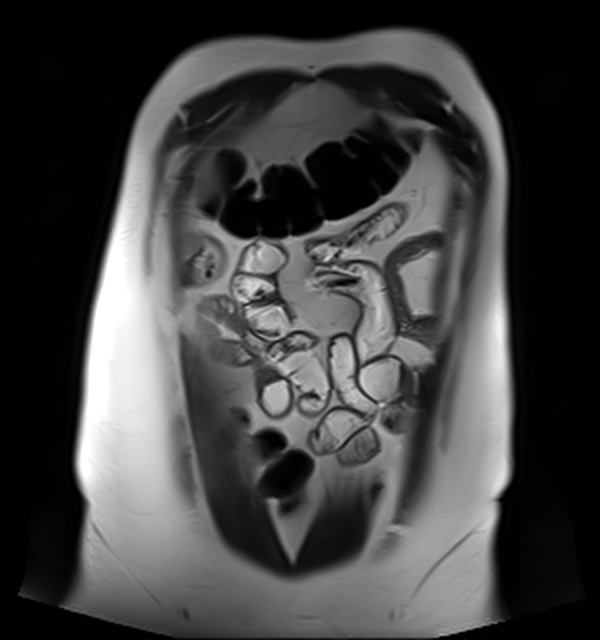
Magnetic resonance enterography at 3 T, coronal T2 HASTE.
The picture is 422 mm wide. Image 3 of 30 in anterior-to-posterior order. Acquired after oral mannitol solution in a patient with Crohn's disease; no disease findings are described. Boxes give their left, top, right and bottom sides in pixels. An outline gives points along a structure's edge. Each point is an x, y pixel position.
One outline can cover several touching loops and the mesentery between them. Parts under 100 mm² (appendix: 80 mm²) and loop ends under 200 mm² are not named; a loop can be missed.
The slice passes through the small intestine on both sides, the transverse colon on both sides and the sigmoid colon.
{"small intestine": "box left=186, top=236, right=227, bottom=285; outline (390, 202) (403, 202) (407, 206) (405, 223) (393, 235) (362, 245) (351, 257) (383, 266) (386, 256) (406, 238) (435, 234) (437, 245) (421, 257) (400, 265) (399, 275) (409, 311) (414, 316) (435, 316) (437, 331) (429, 349) (407, 337) (395, 340) (392, 354) (399, 356) (408, 366) (425, 368) (407, 429) (390, 433) (376, 423) (381, 442) (379, 453) (365, 463) (346, 467) (338, 463) (335, 453) (316, 455) (308, 449) (306, 436) (322, 417) (321, 413) (317, 417) (304, 417) (294, 405) (281, 419) (268, 417) (256, 401) (254, 368) (251, 365) (236, 367) (212, 357) (214, 322) (202, 315) (200, 302) (208, 296) (230, 293) (230, 276) (240, 252) (248, 244) (258, 238) (281, 244) (289, 254) (289, 261) (277, 274) (279, 293) (293, 314) (293, 329) (307, 330) (319, 338) (313, 353) (325, 364) (330, 336) (354, 329) (360, 315) (360, 304) (353, 297) (308, 285) (312, 262) (304, 253) (304, 242) (310, 238) (341, 234), excluding the area inside outline (332, 398) (335, 398) (335, 401) (337, 403) (335, 405) (332, 405) (331, 407) (328, 407) (330, 405) (330, 402) (332, 401)", "transverse colon": "outline (372, 116) (381, 116) (396, 132) (417, 128) (423, 134) (423, 147) (413, 158) (407, 173) (397, 187) (377, 203) (345, 219) (326, 221) (313, 233) (285, 239) (238, 239) (198, 211) (196, 200) (200, 190) (210, 183) (210, 166) (218, 150) (239, 150) (247, 160) (245, 177) (259, 182) (266, 166) (289, 162) (301, 168) (304, 156) (316, 144) (324, 140) (339, 140)", "sigmoid colon": "box left=254, top=428, right=313, bottom=515"}